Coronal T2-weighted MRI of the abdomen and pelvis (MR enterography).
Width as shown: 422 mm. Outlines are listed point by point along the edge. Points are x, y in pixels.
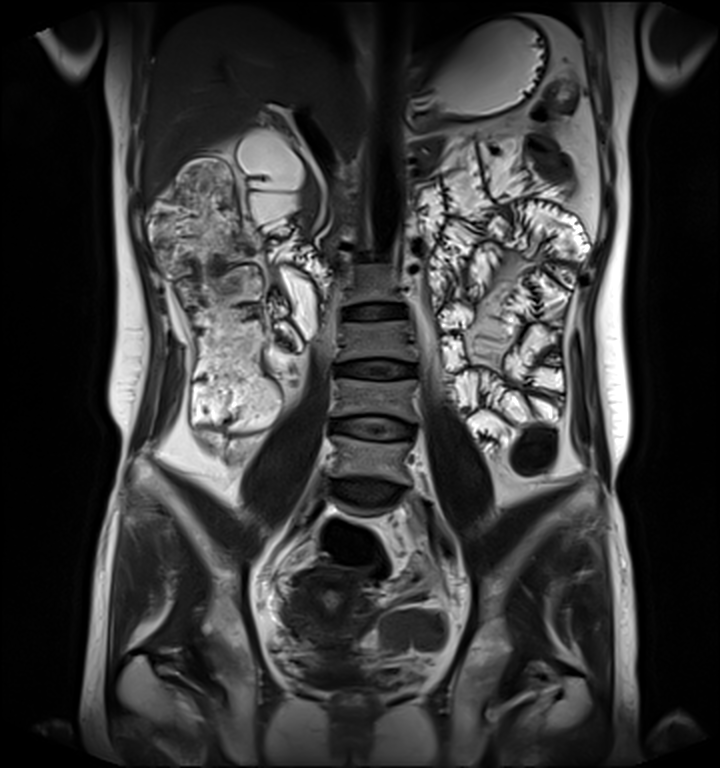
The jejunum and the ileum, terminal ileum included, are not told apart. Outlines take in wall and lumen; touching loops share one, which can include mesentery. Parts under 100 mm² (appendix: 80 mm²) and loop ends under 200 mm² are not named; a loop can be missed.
This slice shows the stomach on the left side, the duodenum on both sides, the jejunum/ileum on both sides, the cecum on the right side, the ascending colon on the right side, the descending colon on the left side, the sigmoid colon and the rectum.
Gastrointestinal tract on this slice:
- Stomach: outline 500,14 531,18 549,38 549,67 535,93 521,107 499,117 475,123 440,123 425,133 414,133 404,121 404,108 422,85 432,60 468,28
- Duodenum: outline 256,126 273,126 309,166 309,181 303,190 303,217 311,239 333,272 327,301 322,301 316,280 305,269 295,263 272,267 264,259 264,240 246,217 246,178 234,161 234,148; outline 434,174 441,182 445,229 428,257 430,246 418,227 416,194
- Jejunum/ileum: outline 280,264 295,264 315,280 317,323 291,367 274,373 264,355 272,332 266,314 262,313 262,300 272,289 274,270; outline 502,136 517,138 521,155 533,173 561,192 561,203 583,222 591,251 581,270 565,328 567,399 561,417 554,421 550,415 552,406 544,399 545,413 522,425 509,445 488,455 470,435 448,395 450,374 440,359 436,318 426,287 426,264 446,229 442,182 436,175 444,154 452,144 466,138, minus the area inside outline 508,256 517,256 531,265 517,276 501,302 499,319 513,341 501,356 501,367 496,371 470,361 464,334 476,321 478,306 492,291 496,274
- Cecum: outline 190,426 207,426 228,436 253,435 232,439 227,448 227,461 222,461 200,449
- Ascending colon: outline 198,156 221,158 239,186 243,247 229,261 253,262 265,274 265,287 253,301 263,326 267,373 281,386 283,403 269,427 259,433 228,435 207,425 188,425 190,380 198,341 196,320 182,309 172,289 174,280 156,271 154,256 142,235 146,206 170,183 182,164
- Descending colon: outline 528,424 555,428 557,439 555,455 549,465 533,477 522,477 510,465 510,448 520,428; outline 556,78 571,78 579,86 579,105 575,113 569,117 558,115 555,121 547,124 551,135 571,160 571,185 565,191 530,167 530,152 524,147 524,140 534,133 530,110 542,97 544,88
- Sigmoid colon: outline 328,518 341,518 373,530 391,560 391,575 385,579 381,575 356,575 324,559 318,534; outline 398,610 431,610 443,614 449,628 445,647 433,655 422,655 415,649 401,655 380,651 378,622 386,614
- Rectum: outline 354,692 371,694 377,700 379,707 375,709 362,709 361,707 357,709 346,709 345,707 334,709 330,707 332,698 342,694 353,694